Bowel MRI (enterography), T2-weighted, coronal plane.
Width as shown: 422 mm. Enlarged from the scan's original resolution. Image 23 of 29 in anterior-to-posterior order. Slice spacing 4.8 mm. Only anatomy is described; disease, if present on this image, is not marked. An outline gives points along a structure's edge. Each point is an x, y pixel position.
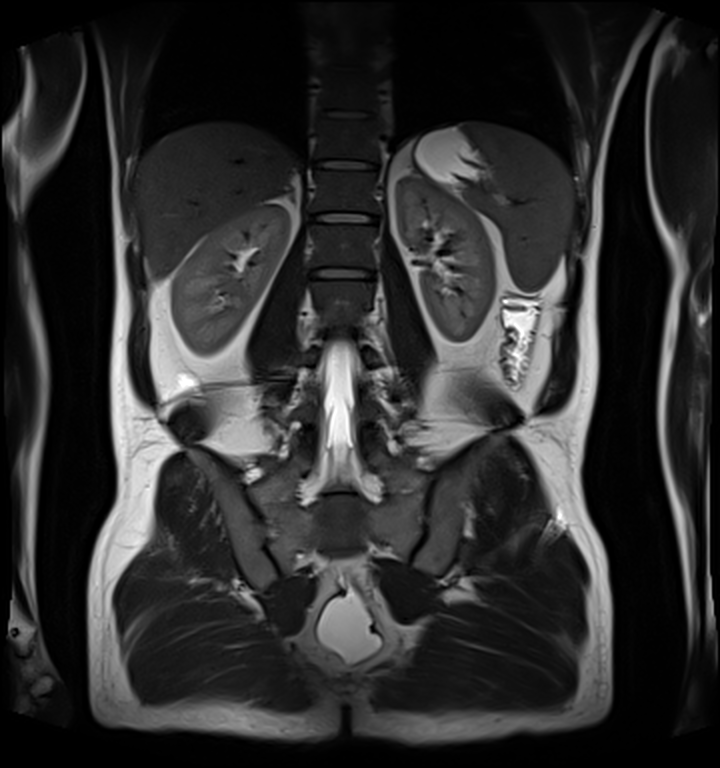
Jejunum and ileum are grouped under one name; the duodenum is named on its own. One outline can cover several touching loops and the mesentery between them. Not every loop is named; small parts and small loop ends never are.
This slice shows the stomach on the patient's left, the ascending colon on the patient's right, the descending colon on the patient's left and the rectum.
The stomach occupies outline (446, 124) (461, 126) (483, 154) (487, 167) (479, 181) (446, 187) (428, 179) (412, 163) (416, 140) (424, 132).
The ascending colon is seen at outline (180, 372) (191, 372) (197, 376) (203, 386) (201, 401) (194, 401) (180, 393) (176, 383).
The descending colon is seen at outline (504, 290) (541, 298) (537, 335) (521, 380) (523, 385) (517, 391) (508, 389) (498, 361) (504, 339) (498, 319) (500, 296).
The rectum lies at outline (336, 590) (361, 590) (383, 636) (383, 649) (355, 667) (342, 663) (314, 639) (316, 614).